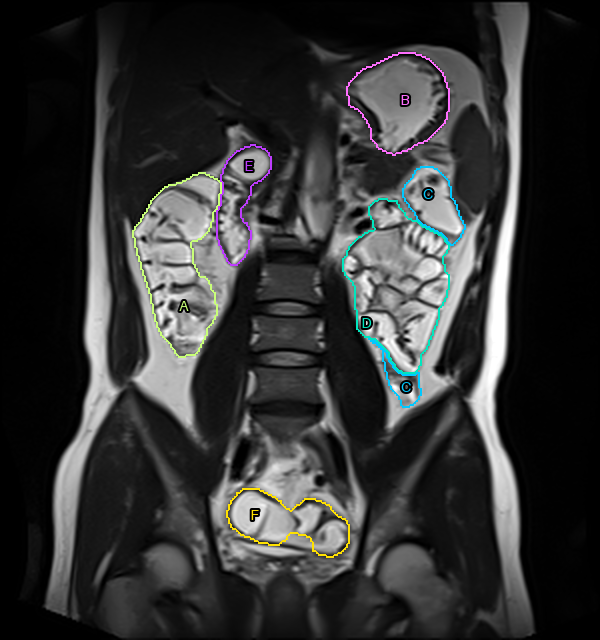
MR enterography, coronal T2-weighted HASTE, with regions outlined and lettered.
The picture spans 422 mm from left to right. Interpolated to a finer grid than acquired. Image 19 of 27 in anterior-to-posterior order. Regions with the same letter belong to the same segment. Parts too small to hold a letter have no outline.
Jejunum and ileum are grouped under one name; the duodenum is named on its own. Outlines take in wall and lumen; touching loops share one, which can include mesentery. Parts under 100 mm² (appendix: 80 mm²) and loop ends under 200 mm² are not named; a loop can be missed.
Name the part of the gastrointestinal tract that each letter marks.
A: ascending colon
B: stomach
C: descending colon
D: small intestine (jejunum and ileum)
E: duodenum
F: sigmoid colon